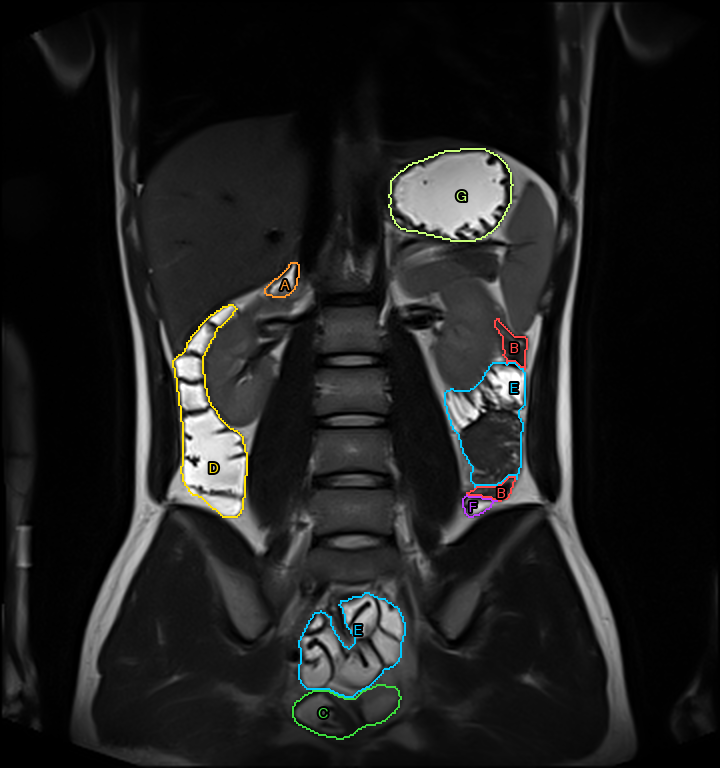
MR enterography, coronal T2-weighted HASTE, with regions outlined and lettered.
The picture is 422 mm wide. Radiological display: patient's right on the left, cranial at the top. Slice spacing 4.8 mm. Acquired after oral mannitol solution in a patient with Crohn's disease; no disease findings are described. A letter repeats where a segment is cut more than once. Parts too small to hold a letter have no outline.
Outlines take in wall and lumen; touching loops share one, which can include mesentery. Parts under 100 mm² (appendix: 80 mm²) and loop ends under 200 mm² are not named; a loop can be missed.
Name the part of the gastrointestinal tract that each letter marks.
A: duodenum
B: descending colon
C: rectum
D: ascending colon
E: small intestine
F: sigmoid colon
G: stomach